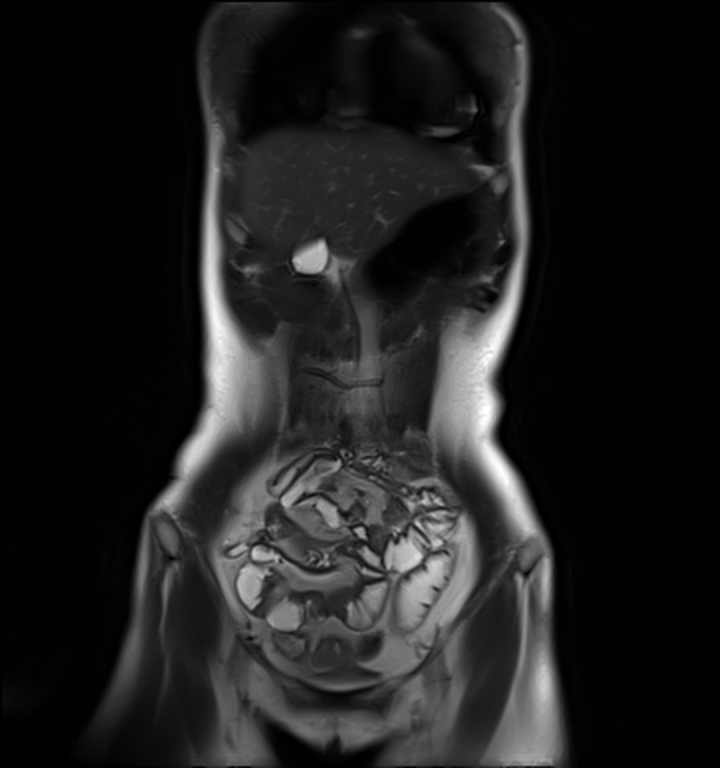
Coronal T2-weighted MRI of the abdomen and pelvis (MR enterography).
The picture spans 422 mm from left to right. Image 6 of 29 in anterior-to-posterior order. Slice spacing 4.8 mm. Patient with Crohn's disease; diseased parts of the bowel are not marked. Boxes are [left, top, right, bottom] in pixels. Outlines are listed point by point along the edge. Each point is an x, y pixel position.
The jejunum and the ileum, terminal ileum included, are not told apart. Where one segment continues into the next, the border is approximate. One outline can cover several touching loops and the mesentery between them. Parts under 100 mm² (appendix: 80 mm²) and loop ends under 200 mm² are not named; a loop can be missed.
The slice passes through the stomach on both sides of the midline, the small intestine (jejunum and ileum) on both sides of the midline, the appendix to the right of the midline and the sigmoid colon to the left of the midline.
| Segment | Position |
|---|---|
| stomach | box [258, 262, 333, 319]; outline 482,182 489,184 491,195 480,197 477,202 485,218 481,235 466,243 455,259 440,265 417,293 403,303 382,305 373,293 364,295 356,289 352,281 354,268 364,254 392,235 408,208 428,196 477,188 |
| small intestine (jejunum and ileum) | outline 316,448 325,448 336,458 338,452 355,452 360,458 375,454 376,450 385,452 389,456 385,470 388,474 414,488 437,486 441,495 459,508 459,521 435,549 409,571 392,573 387,578 387,607 375,624 376,628 383,628 381,653 369,663 344,663 325,675 312,673 309,657 282,657 268,637 264,620 250,615 232,595 236,570 248,557 248,550 264,535 266,508 270,502 278,501 277,495 268,493 264,482 294,458, minus the area inside outline 340,468 354,478 381,488 409,518 397,533 383,538 379,551 370,543 370,528 363,521 354,521 347,526 351,535 318,539 288,515 286,508 307,504 321,514 330,530 341,530 346,525 344,510 325,493 314,493 and outline 316,620 333,620 345,626 357,634 355,645 352,647 352,642 341,633 324,633 312,647 312,636 304,628 |
| appendix | outline 258,528 263,530 263,535 241,555 226,557 222,553 222,542 224,540 227,540 229,545 233,546 238,542 243,542 248,536 255,534 |
| sigmoid colon | outline 444,544 455,546 453,573 439,599 429,606 423,623 415,631 400,633 392,625 394,588 402,574 |